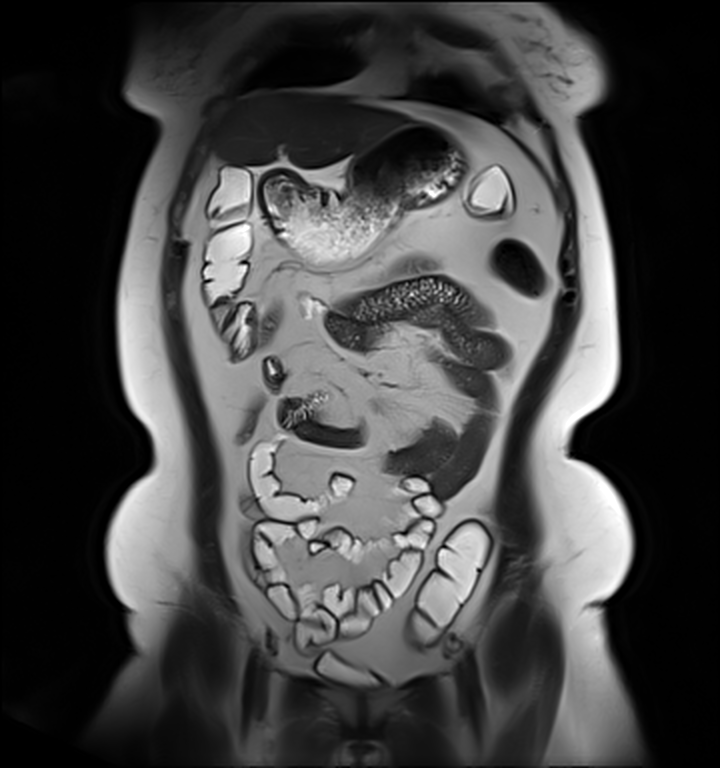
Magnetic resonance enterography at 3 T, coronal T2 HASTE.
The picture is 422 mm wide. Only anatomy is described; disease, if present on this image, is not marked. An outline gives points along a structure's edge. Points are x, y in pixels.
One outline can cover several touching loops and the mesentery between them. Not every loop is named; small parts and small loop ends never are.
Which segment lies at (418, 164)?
Stomach.
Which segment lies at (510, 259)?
Descending colon.
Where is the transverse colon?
Outline 220,164 243,164 251,168 255,180 255,197 247,218 253,230 251,271 245,278 243,293 236,295 235,301 245,298 259,310 259,349 241,361 232,361 222,340 212,335 206,304 200,299 202,244 208,237 210,223 202,206 216,185; outline 296,290 307,290 310,296 321,298 327,304 325,311 309,319 302,317 296,309; outline 494,164 507,168 519,192 519,211 507,221 480,223 460,211 462,192 476,170.
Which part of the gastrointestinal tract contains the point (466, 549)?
Sigmoid colon.
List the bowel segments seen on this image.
This slice shows the stomach on both sides of the midline, the small intestine on both sides of the midline, the transverse colon on both sides of the midline, the descending colon on the patient's left and the sigmoid colon on the patient's left.